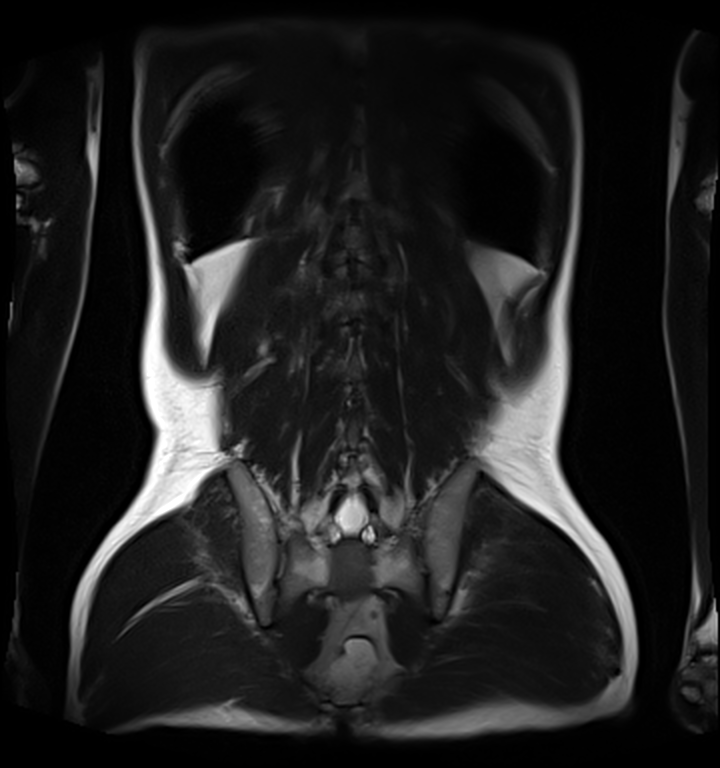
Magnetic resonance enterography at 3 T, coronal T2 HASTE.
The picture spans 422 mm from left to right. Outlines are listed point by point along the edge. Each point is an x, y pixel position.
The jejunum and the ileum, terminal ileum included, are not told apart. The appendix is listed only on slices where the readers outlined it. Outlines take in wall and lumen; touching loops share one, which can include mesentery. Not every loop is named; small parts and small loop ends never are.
Seen on this image: the rectum.
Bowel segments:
- Rectum: outline 350,634 371,636 379,650 379,665 369,685 357,695 338,691 328,679 330,662